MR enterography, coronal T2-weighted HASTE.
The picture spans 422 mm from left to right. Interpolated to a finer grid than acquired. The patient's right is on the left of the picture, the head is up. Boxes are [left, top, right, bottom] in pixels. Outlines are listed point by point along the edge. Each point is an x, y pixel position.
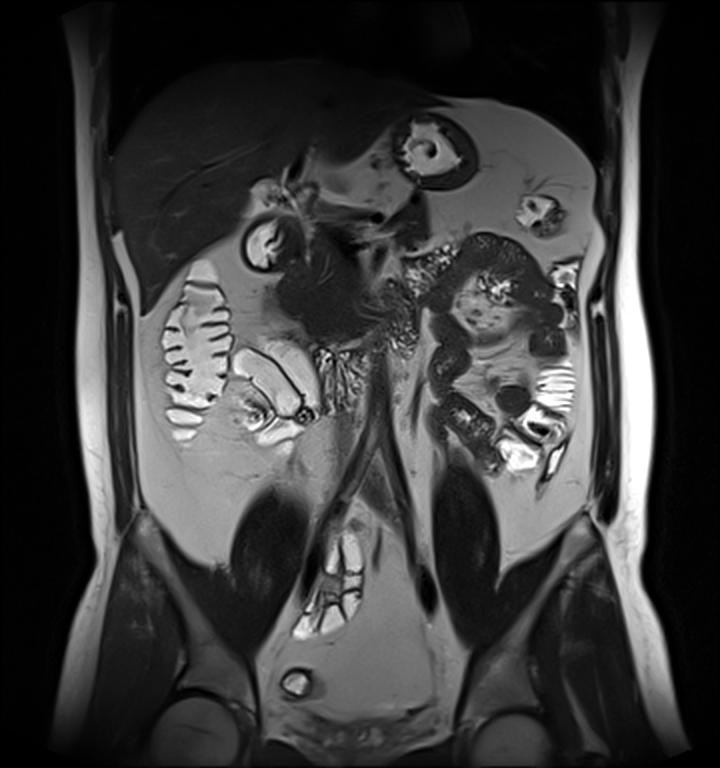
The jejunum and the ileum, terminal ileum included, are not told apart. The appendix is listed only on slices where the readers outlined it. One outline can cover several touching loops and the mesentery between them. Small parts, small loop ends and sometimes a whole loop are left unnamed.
The stomach lies in 2 separate regions: box [240, 212, 299, 273]; box [390, 112, 479, 191].
The duodenum appears in 2 parts: outline 440,250 445,259 421,298 419,337 413,353 403,361 382,357 375,364 351,421 326,413 324,386 310,350 305,343 278,335 276,328 293,328 306,342 325,346 332,352 355,348 380,325 378,294 384,282 402,275 406,258; outline 300,232 301,241 303,242 303,257 293,267 290,267 289,269 280,269 278,271 288,261 290,254 294,251 294,248 300,239.
The small intestine lies in 3 separate regions: box [230, 338, 323, 455]; outline 344,532 355,534 363,550 365,567 361,605 335,633 298,641 290,635 292,624 320,587 324,579 324,558 330,546; outline 478,230 517,240 537,260 563,306 567,357 577,376 573,409 567,416 569,433 545,450 535,469 519,473 502,471 488,475 455,433 448,431 445,439 438,439 428,427 428,412 434,403 428,385 428,364 438,345 430,329 432,312 428,302 446,259 438,246 457,242, excluding the area inside outline 466,286 471,286 474,294 483,296 492,306 517,308 509,329 527,334 527,351 537,360 537,375 531,385 523,379 504,383 497,375 485,380 485,389 493,396 497,409 505,418 499,427 489,413 482,411 454,387 454,382 472,365 472,348 495,348 506,339 503,331 491,329 470,333 450,313 456,294.
The ascending colon is seen at box [160, 258, 233, 445].
The descending colon lies in 3 separate regions: box [516, 194, 567, 239]; outline 568,434 569,443 559,464 559,469 547,482 545,493 538,499 536,497 536,480 542,473 544,462 550,450 557,446; outline 570,256 583,258 577,286 577,341 572,341 566,333 568,314 558,290 548,279 552,264.
Sigmoid colon: box [278, 666, 325, 701].